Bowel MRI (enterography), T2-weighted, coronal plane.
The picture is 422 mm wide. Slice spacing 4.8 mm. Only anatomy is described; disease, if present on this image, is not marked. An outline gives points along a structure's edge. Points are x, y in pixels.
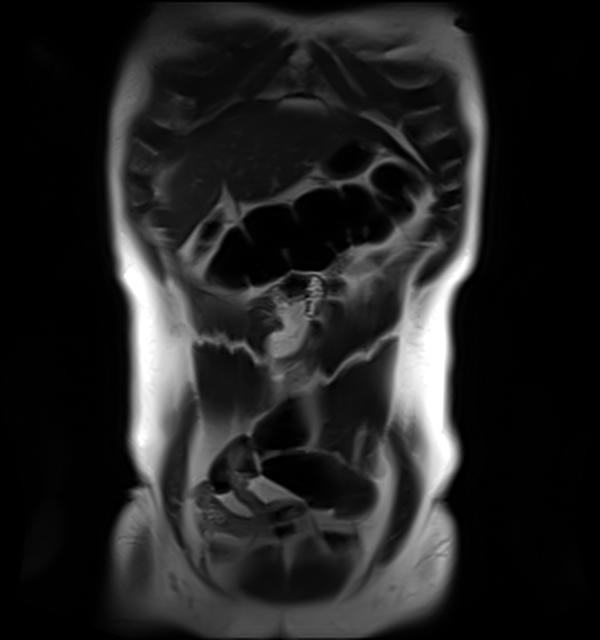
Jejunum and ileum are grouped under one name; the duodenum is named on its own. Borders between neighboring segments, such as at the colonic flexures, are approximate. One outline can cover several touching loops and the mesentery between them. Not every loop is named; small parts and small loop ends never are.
Seen on this image: the stomach to the left of the midline, the small bowel on both sides of the midline, the transverse colon on both sides of the midline and the sigmoid colon.
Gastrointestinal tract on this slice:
- Stomach: outline 348,138 369,140 375,157 363,173 347,179 332,179 322,171 322,160
- Small bowel: outline 242,434 253,438 255,451 259,454 255,454 255,463 261,473 249,482 249,489 266,504 297,502 303,506 303,513 289,520 295,529 285,537 276,537 272,533 274,526 269,523 260,523 251,535 243,537 223,531 204,535 198,527 200,508 194,501 194,488 206,479 214,458, not counting the area inside outline 224,496 233,496 249,513 244,515 232,511 224,503; outline 340,258 345,258 347,263 335,275 345,282 345,291 332,295 331,299 341,304 341,313 333,319 319,318 323,326 319,337 308,339 310,318 304,313 304,302 297,299 289,305 278,305 275,308 275,313 283,322 281,331 262,337 252,327 248,308 254,298 278,284 288,296 297,296 304,289 308,276 315,274 322,278 331,278
- Transverse colon: outline 382,162 407,166 425,186 421,197 415,200 415,213 396,225 391,237 383,243 348,247 323,271 290,271 271,283 245,289 210,285 204,277 209,255 197,265 188,263 186,256 210,212 223,212 225,232 237,226 250,208 291,202 312,188 361,184 373,192 370,174
- Sigmoid colon: outline 292,396 301,400 301,409 309,426 309,439 297,449 327,456 340,468 367,480 375,488 375,503 361,515 340,517 333,509 314,509 262,473 264,456 258,445 256,428 282,400